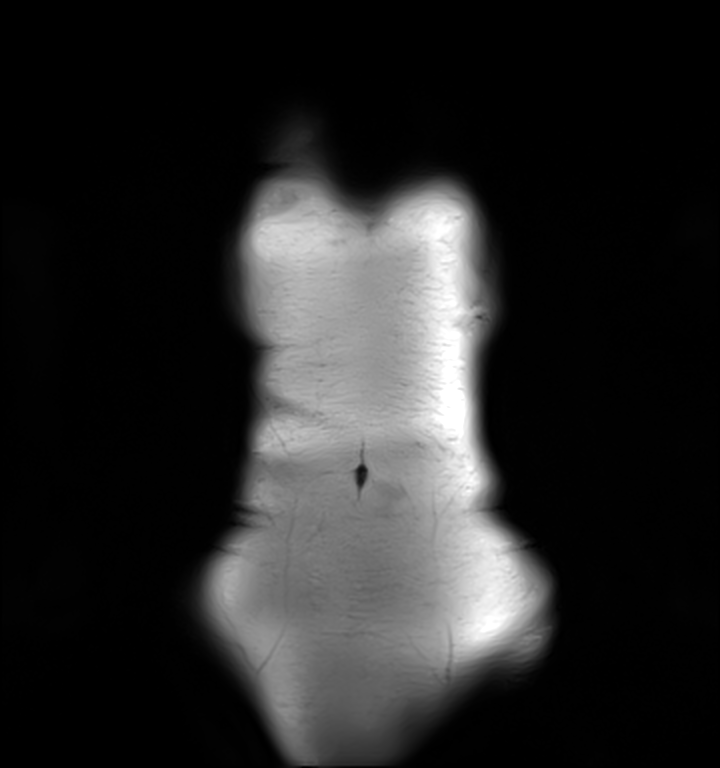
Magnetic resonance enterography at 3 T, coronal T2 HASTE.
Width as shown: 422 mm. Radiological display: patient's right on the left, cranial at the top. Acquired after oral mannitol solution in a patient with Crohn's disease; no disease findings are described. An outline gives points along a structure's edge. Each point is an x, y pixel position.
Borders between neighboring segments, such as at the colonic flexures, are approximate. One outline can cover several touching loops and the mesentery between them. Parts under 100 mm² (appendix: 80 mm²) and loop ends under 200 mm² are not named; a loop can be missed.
No stomach, small bowel, colon or rectum is identified on this slice.